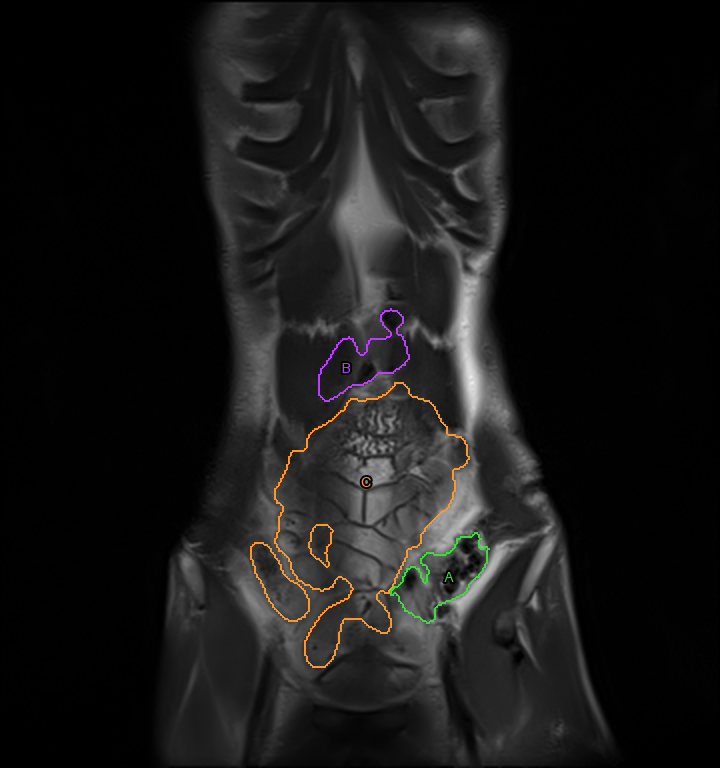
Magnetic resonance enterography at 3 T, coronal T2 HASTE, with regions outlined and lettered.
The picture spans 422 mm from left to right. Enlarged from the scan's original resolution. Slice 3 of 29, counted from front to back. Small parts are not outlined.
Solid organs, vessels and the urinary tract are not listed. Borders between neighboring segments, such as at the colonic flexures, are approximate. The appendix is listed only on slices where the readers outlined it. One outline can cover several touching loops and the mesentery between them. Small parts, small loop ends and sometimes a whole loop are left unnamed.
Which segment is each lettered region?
A: sigmoid colon
B: transverse colon
C: small intestine